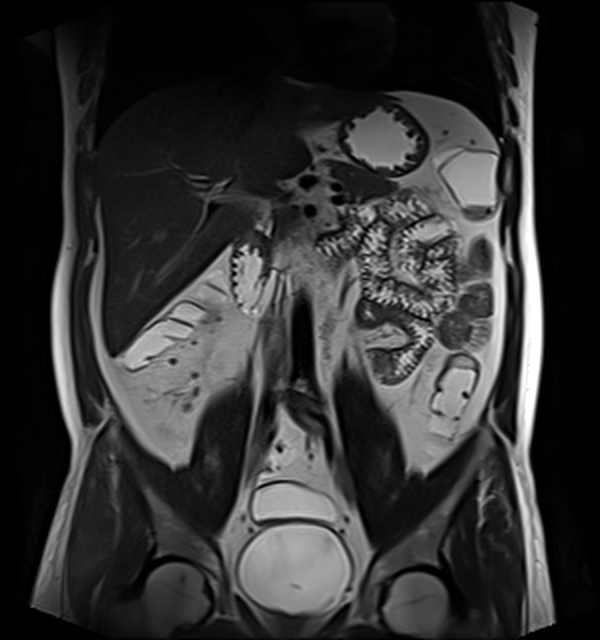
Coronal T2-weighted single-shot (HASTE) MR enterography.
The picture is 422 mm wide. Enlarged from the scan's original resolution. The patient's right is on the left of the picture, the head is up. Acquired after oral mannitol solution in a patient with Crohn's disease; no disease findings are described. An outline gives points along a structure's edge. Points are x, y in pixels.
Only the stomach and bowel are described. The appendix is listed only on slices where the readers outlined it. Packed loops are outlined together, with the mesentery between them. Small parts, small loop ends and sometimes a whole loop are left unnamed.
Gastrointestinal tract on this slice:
- Stomach: outline (386, 98) (403, 106) (429, 136) (429, 151) (423, 163) (399, 177) (374, 173) (358, 165) (338, 145) (338, 128) (344, 120)
- Duodenum: outline (252, 230) (259, 232) (259, 245) (267, 263) (289, 274) (293, 280) (291, 293) (259, 315) (246, 315) (238, 309) (230, 293) (226, 261) (234, 244); outline (352, 204) (361, 204) (359, 219) (363, 222) (365, 231) (355, 253) (335, 273) (322, 273) (314, 263) (312, 240) (320, 232) (333, 230) (338, 225) (340, 214)
- Small intestine (jejunum and ileum): outline (402, 190) (419, 192) (436, 212) (453, 224) (459, 236) (460, 258) (469, 258) (482, 268) (489, 266) (487, 281) (493, 290) (493, 313) (489, 318) (491, 333) (483, 345) (459, 351) (450, 351) (436, 343) (405, 381) (399, 385) (382, 385) (364, 361) (364, 352) (378, 346) (403, 346) (408, 336) (391, 323) (373, 329) (360, 329) (356, 325) (354, 308) (360, 297) (360, 266) (354, 254) (366, 231) (360, 219) (362, 204) (393, 196), excluding the area inside outline (390, 250) (395, 250) (399, 254) (399, 269) (407, 272) (415, 280) (415, 283) (400, 281) (392, 275) (394, 268) (390, 259)
- Ascending colon: outline (212, 270) (229, 274) (225, 276) (229, 284) (227, 299) (212, 309) (207, 319) (196, 325) (187, 339) (178, 341) (145, 369) (133, 373) (124, 369) (120, 356) (134, 338) (176, 302) (189, 298) (204, 274)
- Descending colon: outline (456, 352) (467, 352) (479, 362) (479, 379) (463, 412) (459, 433) (449, 440) (451, 443) (434, 443) (442, 440) (428, 427) (428, 400) (444, 360); outline (456, 146) (491, 150) (499, 158) (499, 203) (495, 213) (487, 219) (472, 221) (462, 213) (432, 161) (438, 152); outline (478, 234) (489, 240) (491, 261) (485, 267) (470, 259) (470, 244)
- Sigmoid colon: outline (272, 480) (295, 480) (327, 494) (335, 502) (337, 517) (333, 521) (288, 519) (256, 525) (248, 513) (250, 492)